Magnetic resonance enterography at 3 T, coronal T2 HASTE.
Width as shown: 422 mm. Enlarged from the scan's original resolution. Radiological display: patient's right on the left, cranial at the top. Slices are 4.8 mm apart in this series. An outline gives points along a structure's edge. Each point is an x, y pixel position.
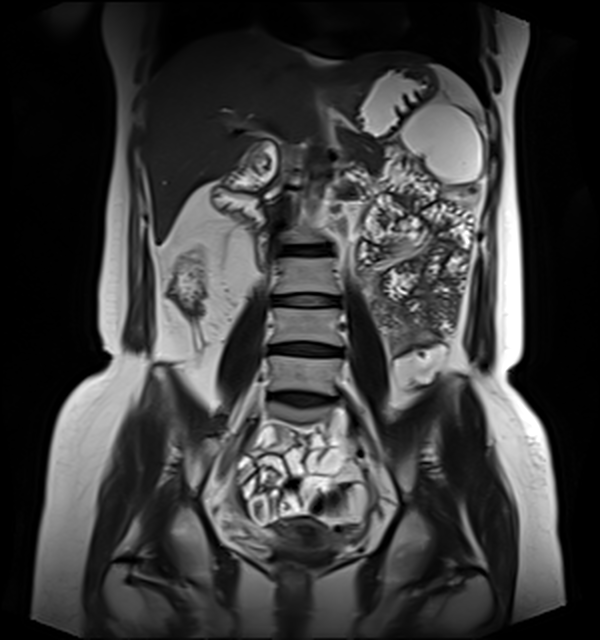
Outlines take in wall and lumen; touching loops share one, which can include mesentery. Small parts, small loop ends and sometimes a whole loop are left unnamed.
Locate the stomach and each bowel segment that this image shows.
Stomach: outline (408, 62) (419, 62) (433, 70) (437, 78) (435, 93) (389, 137) (374, 139) (364, 135) (348, 119) (346, 112) (356, 105) (382, 70).
Duodenum, 2 separate parts: outline (258, 138) (269, 138) (281, 146) (281, 175) (277, 183) (261, 196) (267, 230) (267, 269) (263, 273) (256, 269) (246, 232) (227, 213) (214, 209) (210, 203) (210, 190) (238, 165) (240, 156); outline (350, 166) (361, 166) (369, 174) (369, 199) (365, 203) (356, 201) (356, 186) (344, 177) (346, 168).
The small intestine (jejunum and ileum) lies in 2 separate regions: outline (264, 424) (279, 428) (279, 443) (269, 448) (272, 452) (281, 454) (292, 445) (288, 430) (303, 432) (308, 428) (319, 428) (330, 442) (343, 450) (347, 459) (339, 473) (333, 476) (329, 489) (315, 498) (311, 513) (278, 519) (262, 527) (246, 517) (234, 476) (238, 458) (252, 447), not counting the area inside outline (290, 480) (297, 480) (297, 483) (295, 485) (290, 485); outline (386, 142) (401, 142) (408, 152) (419, 156) (441, 182) (443, 195) (467, 206) (475, 218) (457, 325) (455, 331) (443, 339) (396, 343) (384, 335) (370, 311) (372, 292) (356, 271) (360, 216) (370, 199) (370, 174) (366, 168) (380, 163) (382, 144), not counting the area inside outline (404, 252) (411, 252) (411, 255) (408, 255) (403, 259) (398, 259) (395, 263) (392, 263) (391, 265) (388, 265) (387, 267) (380, 269) (380, 264) (382, 262) (385, 262) (390, 258) (395, 258) (396, 256) (403, 254).
Appendix: outline (194, 322) (199, 324) (201, 337) (205, 342) (205, 349) (201, 355) (194, 353) (194, 340) (190, 327) (190, 324).
The cecum occupies outline (172, 278) (177, 278) (186, 288) (201, 288) (207, 296) (207, 311) (193, 323) (188, 323) (164, 299) (164, 290).
The ascending colon lies at outline (190, 250) (199, 250) (203, 256) (203, 283) (207, 293) (201, 287) (186, 287) (177, 277) (172, 277) (178, 256).
Transverse colon, 2 separate parts: outline (426, 104) (453, 104) (463, 111) (439, 134) (435, 145) (422, 151) (420, 157) (408, 151) (400, 139) (400, 132) (412, 114); outline (442, 182) (475, 182) (475, 203) (464, 205) (448, 199) (444, 195).
Descending colon, 2 separate parts: outline (430, 340) (443, 340) (449, 346) (447, 359) (425, 385) (402, 385) (392, 369) (394, 354) (408, 344); outline (462, 112) (473, 116) (481, 128) (485, 142) (485, 171) (477, 181) (446, 183) (426, 167) (422, 152) (433, 148) (440, 134).
Sigmoid colon: outline (354, 480) (363, 482) (371, 494) (369, 515) (365, 521) (359, 525) (346, 525) (335, 517) (312, 513) (312, 504) (320, 494) (342, 482).
The rectum lies at outline (286, 570) (295, 570) (296, 572) (299, 572) (303, 576) (303, 579) (299, 583) (294, 583) (293, 585) (284, 583) (282, 574).